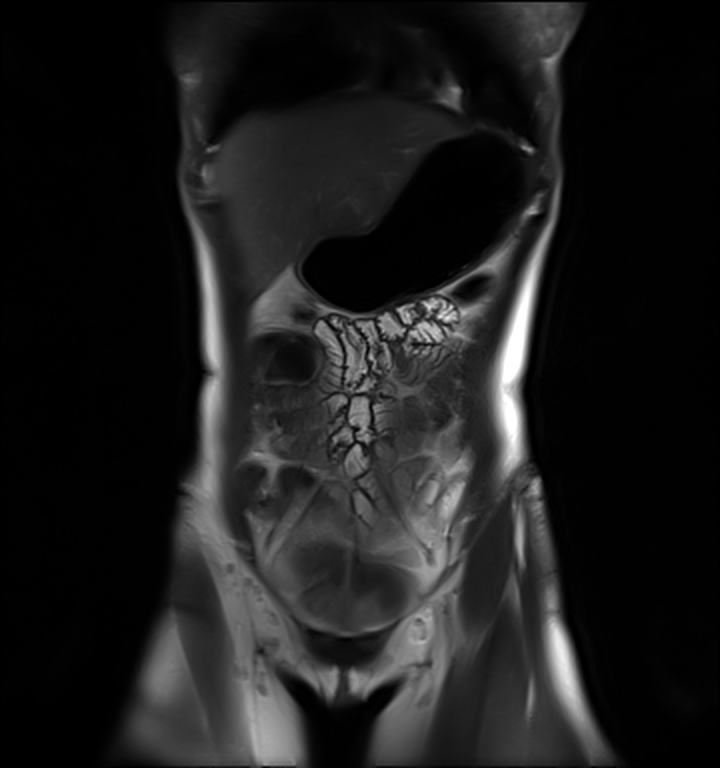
Coronal T2-weighted single-shot (HASTE) MR enterography.
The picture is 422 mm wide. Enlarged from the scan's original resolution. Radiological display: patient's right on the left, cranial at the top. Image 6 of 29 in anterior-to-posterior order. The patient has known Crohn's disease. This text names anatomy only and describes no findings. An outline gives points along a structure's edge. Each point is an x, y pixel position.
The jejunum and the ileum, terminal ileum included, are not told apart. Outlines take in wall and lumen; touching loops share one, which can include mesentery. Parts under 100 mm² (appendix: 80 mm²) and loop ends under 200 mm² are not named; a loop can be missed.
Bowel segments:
- Stomach: outline (472, 130) (497, 132) (521, 148) (529, 158) (535, 186) (531, 203) (485, 261) (435, 291) (361, 313) (328, 307) (304, 287) (296, 275) (296, 266) (316, 242) (328, 236) (369, 232) (390, 209) (434, 144)
- Small bowel: outline (428, 294) (449, 298) (457, 306) (459, 323) (451, 336) (457, 345) (445, 363) (413, 385) (402, 383) (393, 373) (387, 374) (387, 379) (397, 386) (397, 397) (407, 400) (401, 429) (395, 436) (397, 463) (429, 458) (439, 466) (444, 478) (461, 476) (465, 480) (465, 495) (455, 517) (447, 523) (433, 513) (406, 515) (401, 527) (391, 535) (364, 533) (345, 513) (312, 505) (324, 484) (334, 480) (348, 482) (329, 467) (278, 455) (272, 447) (278, 431) (272, 418) (294, 392) (305, 390) (314, 381) (322, 367) (322, 344) (312, 331) (318, 318) (328, 314) (341, 314) (350, 320) (371, 318) (400, 302)
- Transverse colon: outline (476, 272) (489, 272) (491, 287) (479, 301) (462, 305) (450, 292) (456, 284)
- Sigmoid colon: outline (244, 462) (261, 462) (267, 468) (267, 475) (259, 485) (268, 494) (274, 491) (274, 484) (278, 481) (276, 472) (288, 462) (311, 468) (317, 474) (317, 481) (311, 487) (294, 489) (289, 505) (275, 515) (250, 511) (234, 491) (236, 470); outline (268, 332) (307, 336) (315, 346) (315, 371) (301, 383) (264, 381) (256, 373) (252, 342)